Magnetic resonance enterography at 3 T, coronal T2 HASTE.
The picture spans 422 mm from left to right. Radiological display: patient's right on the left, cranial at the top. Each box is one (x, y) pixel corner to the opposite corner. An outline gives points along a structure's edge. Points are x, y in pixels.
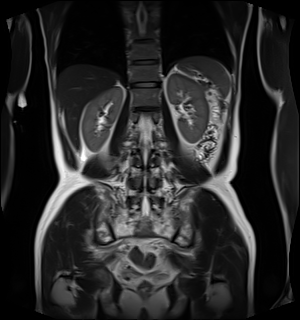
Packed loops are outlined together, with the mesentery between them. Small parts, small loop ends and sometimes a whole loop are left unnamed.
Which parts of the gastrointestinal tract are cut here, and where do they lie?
The small intestine (jejunum and ileum) is seen at outline 213,107 218,109 220,117 220,123 216,126 218,137 213,154 206,162 202,162 196,159 195,150 197,145 202,140 207,125 211,121 211,109.
Sigmoid colon: outline 134,246 138,246 145,255 149,252 155,255 148,259 146,264 147,268 138,267 129,259 128,254.
Rectum, 2 separate parts: box (137, 280) to (152, 295); outline 153,256 155,256 155,257 156,258 155,259 155,263 152,267 148,268 147,267 148,261 149,260 149,259.